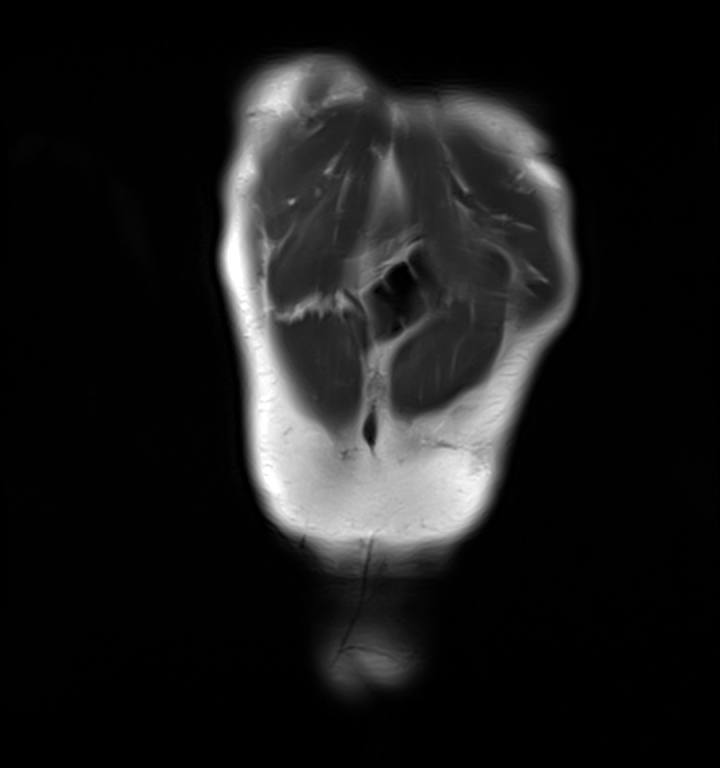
Magnetic resonance enterography at 3 T, coronal T2 HASTE.
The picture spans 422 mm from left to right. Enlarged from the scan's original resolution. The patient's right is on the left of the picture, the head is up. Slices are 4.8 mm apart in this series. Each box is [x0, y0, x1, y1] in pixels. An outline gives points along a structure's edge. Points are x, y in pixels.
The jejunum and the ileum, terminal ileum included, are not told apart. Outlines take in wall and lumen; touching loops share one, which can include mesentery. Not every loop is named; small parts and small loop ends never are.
Seen on this image: the transverse colon.
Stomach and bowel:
- Transverse colon: box [368, 252, 425, 339]